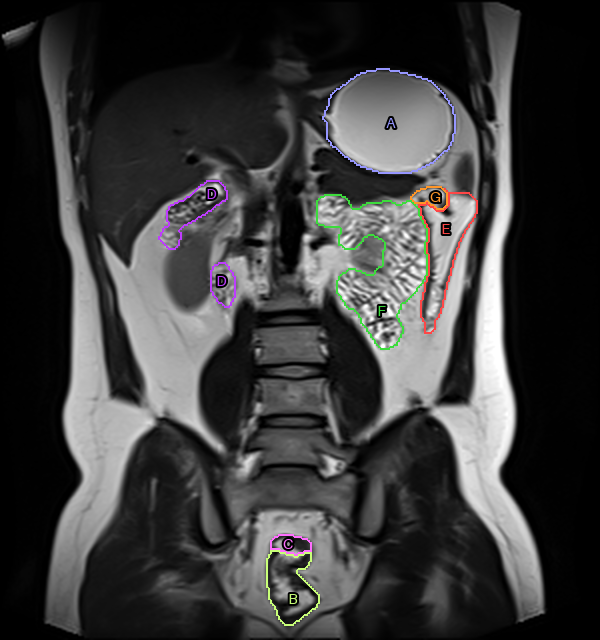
MR enterography, coronal T2-weighted HASTE, with regions outlined and lettered.
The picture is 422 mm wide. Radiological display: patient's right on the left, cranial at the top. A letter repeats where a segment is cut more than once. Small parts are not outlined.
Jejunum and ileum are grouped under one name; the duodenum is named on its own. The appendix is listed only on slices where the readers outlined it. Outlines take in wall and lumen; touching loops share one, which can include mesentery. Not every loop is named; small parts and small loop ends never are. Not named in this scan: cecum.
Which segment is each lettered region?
A: stomach
B: rectum
C: sigmoid colon
D: duodenum
E: descending colon
F: small intestine
G: transverse colon